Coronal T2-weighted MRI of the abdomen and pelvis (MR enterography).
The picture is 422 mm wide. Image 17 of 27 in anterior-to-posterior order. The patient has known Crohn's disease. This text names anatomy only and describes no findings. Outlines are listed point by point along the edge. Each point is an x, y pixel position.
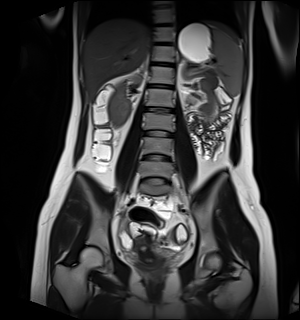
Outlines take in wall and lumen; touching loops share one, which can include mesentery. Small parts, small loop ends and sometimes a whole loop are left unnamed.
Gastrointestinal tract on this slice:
- Stomach: outline (196, 22) (202, 23) (209, 28) (212, 39) (210, 49) (211, 56) (208, 60) (201, 63) (193, 63) (184, 58) (179, 52) (176, 42) (179, 31) (186, 25)
- Small intestine: outline (131, 221) (141, 224) (147, 224) (157, 231) (165, 232) (166, 234) (161, 237) (156, 237) (148, 232) (144, 232) (141, 235) (134, 237) (132, 246) (129, 249) (127, 249) (123, 247) (120, 242) (119, 232) (122, 230) (128, 232) (128, 224); outline (141, 196) (172, 202) (173, 209) (171, 211) (171, 216) (168, 219) (161, 217) (150, 207) (146, 206) (138, 199); outline (187, 103) (191, 103) (192, 108) (203, 115) (209, 121) (212, 121) (218, 115) (218, 113) (220, 114) (227, 111) (231, 113) (231, 118) (224, 130) (224, 136) (213, 148) (211, 157) (207, 160) (196, 152) (190, 138) (184, 111)
- Ascending colon: outline (106, 84) (111, 84) (114, 88) (114, 91) (109, 97) (107, 103) (109, 122) (112, 129) (112, 156) (106, 170) (98, 172) (91, 154) (93, 129) (91, 108) (99, 91)
- Descending colon: outline (223, 137) (224, 137) (225, 140) (224, 150) (219, 155) (217, 160) (213, 161) (211, 158) (213, 155) (214, 148); outline (218, 85) (220, 85) (233, 99) (230, 108) (220, 113) (219, 112) (219, 103) (214, 92) (214, 89)
- Sigmoid colon: outline (135, 206) (141, 206) (152, 210) (160, 218) (164, 220) (164, 226) (162, 228) (158, 228) (147, 221) (134, 221) (130, 219) (128, 212); outline (178, 223) (182, 223) (189, 232) (189, 238) (183, 244) (176, 244) (167, 238) (168, 232)